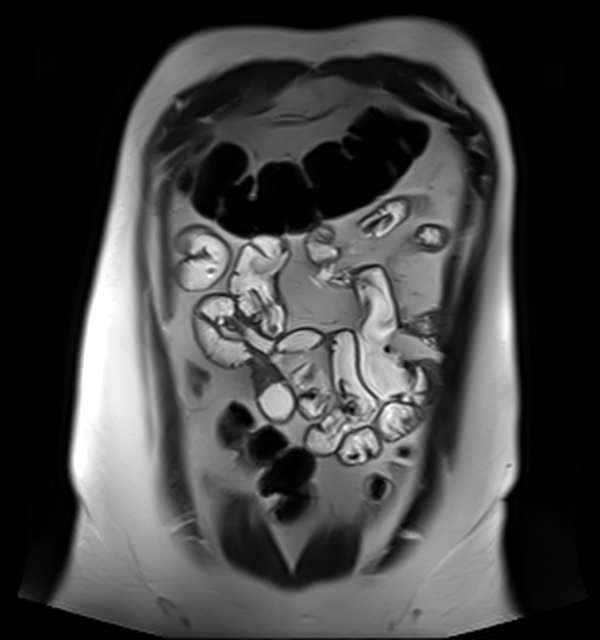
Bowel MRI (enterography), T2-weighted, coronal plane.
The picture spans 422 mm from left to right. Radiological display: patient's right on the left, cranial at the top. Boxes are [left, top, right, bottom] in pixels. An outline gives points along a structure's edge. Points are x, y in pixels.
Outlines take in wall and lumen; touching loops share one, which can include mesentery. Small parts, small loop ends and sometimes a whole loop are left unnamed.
Stomach and bowel:
- Jejunum/ileum: outline 190,224 203,224 219,234 231,246 234,258 240,246 260,234 275,234 289,242 291,257 277,278 281,299 287,308 288,330 300,326 311,326 322,332 338,328 357,330 364,317 364,308 349,287 332,287 312,281 316,266 304,251 304,238 322,224 331,226 335,232 335,243 341,248 341,257 337,260 340,266 357,268 364,264 381,264 387,270 397,305 406,318 428,310 439,310 439,375 431,388 423,421 401,439 384,443 379,457 353,467 342,465 333,455 318,457 302,447 304,430 312,422 299,413 294,413 285,423 268,421 256,405 250,368 247,365 235,369 218,367 204,357 194,341 194,304 204,294 225,292 228,274 205,291 186,291 178,285 176,266 184,256 176,245 176,238 180,230, minus the area inside outline 398,332 419,338 439,355 406,359 390,343 392,336 and outline 320,346 323,346 327,352 327,369 312,361 308,355; box [188, 364, 209, 395]; outline 420,194 429,198 429,207 423,213 412,213 379,239 368,239 360,233 356,222 384,200 394,196; box [408, 224, 449, 253]
- Transverse colon: outline 366,106 393,108 412,118 421,118 431,128 431,139 425,153 413,162 389,193 353,213 326,219 305,233 260,233 244,239 230,235 217,223 200,217 178,189 180,174 193,168 220,140 231,140 243,146 249,156 247,171 255,174 268,160 285,158 297,162 314,144 339,138 350,120
- Descending colon: box [366, 474, 395, 499]; box [388, 444, 413, 477]
- Sigmoid colon: outline 234,402 251,406 268,426 273,426 287,438 290,446 305,448 313,454 315,471 309,481 315,499 311,509 295,523 280,525 272,519 270,510 280,496 274,493 266,497 260,493 258,482 264,472 250,473 240,469 228,452 216,443 212,433 214,418 224,406